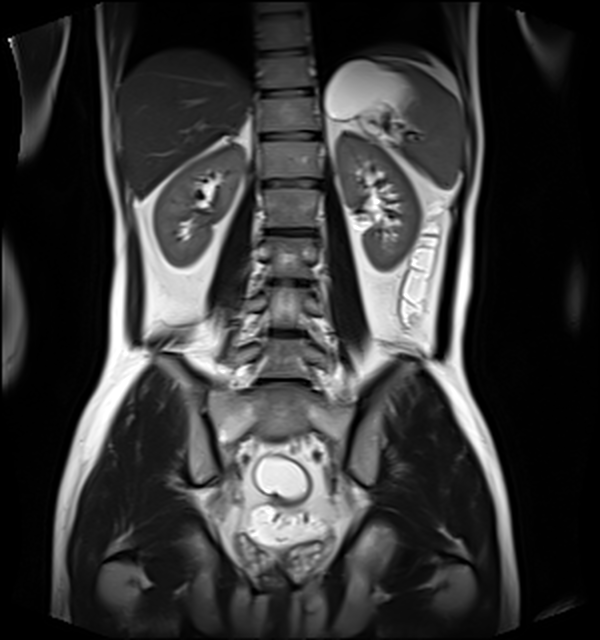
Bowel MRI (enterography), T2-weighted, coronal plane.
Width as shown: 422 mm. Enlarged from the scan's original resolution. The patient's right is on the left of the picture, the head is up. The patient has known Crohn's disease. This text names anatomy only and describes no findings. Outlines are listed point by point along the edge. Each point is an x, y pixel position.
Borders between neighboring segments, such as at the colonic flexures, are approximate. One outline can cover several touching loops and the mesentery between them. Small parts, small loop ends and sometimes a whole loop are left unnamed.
The stomach lies at outline 350,58 377,60 409,78 411,97 403,106 399,121 334,121 324,113 324,84 330,74.
The descending colon is seen at outline 436,196 443,198 443,213 439,216 441,241 437,248 435,269 429,280 429,291 421,317 411,329 404,329 396,311 398,288 424,223 428,202.
The sigmoid colon lies at outline 266,502 273,502 280,512 315,514 325,522 325,531 317,539 297,547 262,547 248,533 248,516 254,506.
The rectum lies in 2 separate regions: outline 266,454 289,456 309,472 313,491 303,503 282,507 254,487 254,464; outline 282,558 287,560 285,569 291,583 283,589 264,587 258,576 274,562 281,562.